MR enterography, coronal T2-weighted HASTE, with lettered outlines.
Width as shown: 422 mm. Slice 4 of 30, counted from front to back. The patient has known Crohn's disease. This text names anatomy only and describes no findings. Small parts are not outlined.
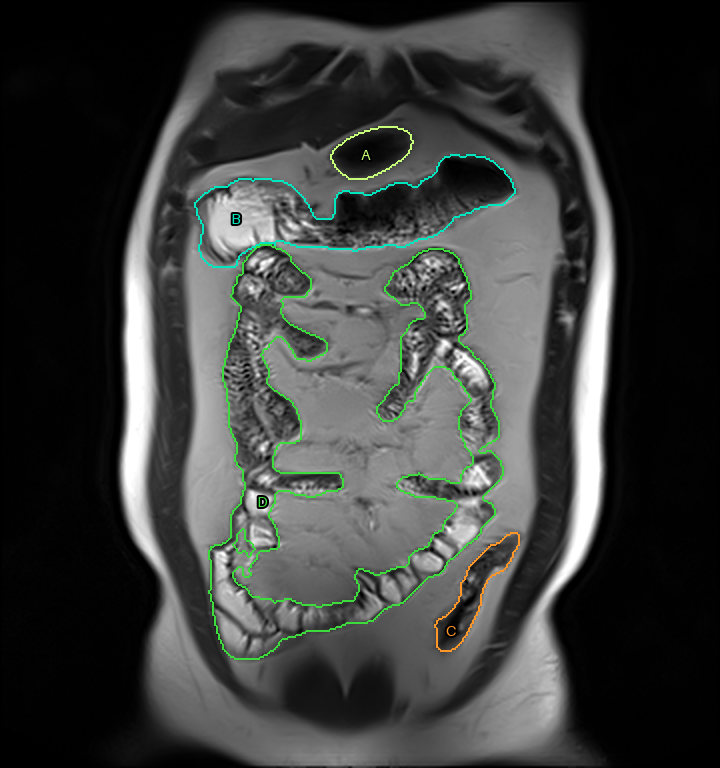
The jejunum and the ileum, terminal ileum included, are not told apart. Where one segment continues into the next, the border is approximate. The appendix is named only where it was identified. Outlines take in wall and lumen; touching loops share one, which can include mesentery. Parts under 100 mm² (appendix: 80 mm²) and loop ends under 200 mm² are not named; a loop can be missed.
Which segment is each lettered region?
A: stomach
B: transverse colon
C: sigmoid colon
D: small intestine